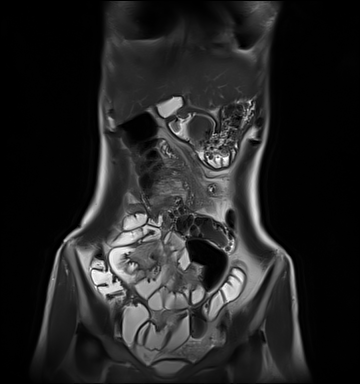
Coronal T2-weighted MRI of the abdomen and pelvis (MR enterography).
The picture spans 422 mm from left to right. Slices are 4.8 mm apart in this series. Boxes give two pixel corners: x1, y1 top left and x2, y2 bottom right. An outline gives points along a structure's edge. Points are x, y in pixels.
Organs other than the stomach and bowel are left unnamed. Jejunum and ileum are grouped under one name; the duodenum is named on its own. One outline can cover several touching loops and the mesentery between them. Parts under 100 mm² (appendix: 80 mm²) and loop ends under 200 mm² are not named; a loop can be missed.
This slice shows the stomach, the small intestine on both sides, the cecum on the right side, the ascending colon on the right side, the transverse colon on both sides and the sigmoid colon.
The stomach occupies outline 174,95 181,96 188,106 207,112 217,120 220,108 231,100 242,96 256,97 258,109 254,122 241,139 234,160 227,168 215,170 205,166 198,159 193,149 173,136 168,130 165,121 155,113 152,107 154,103.
The small intestine is seen at outline 161,138 165,139 170,146 186,160 196,180 205,189 210,183 214,183 217,186 217,191 211,196 205,194 214,202 215,211 213,213 207,212 204,206 197,211 198,212 187,210 184,215 175,221 175,231 189,238 184,240 188,257 191,260 191,266 186,270 182,271 177,267 176,260 170,255 170,249 166,245 162,247 159,242 150,241 142,243 136,246 129,255 129,257 137,262 145,271 147,271 155,263 161,266 167,264 169,266 169,272 166,277 167,286 171,290 178,290 184,286 193,287 200,282 203,286 204,297 200,304 211,294 201,305 200,312 207,323 208,330 198,341 188,338 176,349 168,350 164,348 158,351 150,351 143,347 132,345 141,327 150,319 150,311 141,300 138,303 127,301 126,283 111,270 108,264 106,256 111,247 106,242 106,235 111,228 119,230 119,224 128,213 124,204 124,194 126,192 131,193 137,189 141,193 142,192 145,199 151,198 155,207 159,203 165,202 166,198 170,195 179,195 183,199 188,195 188,191 181,185 181,180 178,177 170,177 163,180 160,178 168,168 177,169 175,163 170,159 163,157 163,163 158,148, minus the area inside outline 151,311 168,311 171,312 171,314 165,319 160,326 158,326 151,319.
Cecum: outline 125,298 130,304 138,304 141,301 149,311 149,319 140,327 131,345 127,345 123,338 122,309 115,309.
The ascending colon lies at outline 99,245 104,248 103,254 107,258 107,264 110,270 123,282 125,287 124,298 122,299 121,303 114,308 109,307 107,303 100,296 89,275 91,258 94,253 95,247.
The transverse colon appears in 2 parts: outline 143,112 150,114 158,126 156,133 156,136 159,138 157,148 162,163 166,166 165,171 159,176 160,180 150,187 150,198 143,196 143,190 139,183 140,175 136,171 135,163 132,159 132,150 125,143 122,135 118,131 118,126 122,122; outline 229,210 233,212 236,238 236,249 230,254 222,253 207,241 190,238 176,231 176,221 184,216 187,211 210,215 221,223 225,223 226,213.
The sigmoid colon occupies outline 186,239 207,242 214,249 227,255 226,275 233,265 231,262 233,259 241,260 245,266 246,283 243,291 236,299 226,304 210,322 207,322 202,315 202,305 219,287 224,279 210,291 206,292 204,290 203,283 200,281 203,266 189,257 185,245.